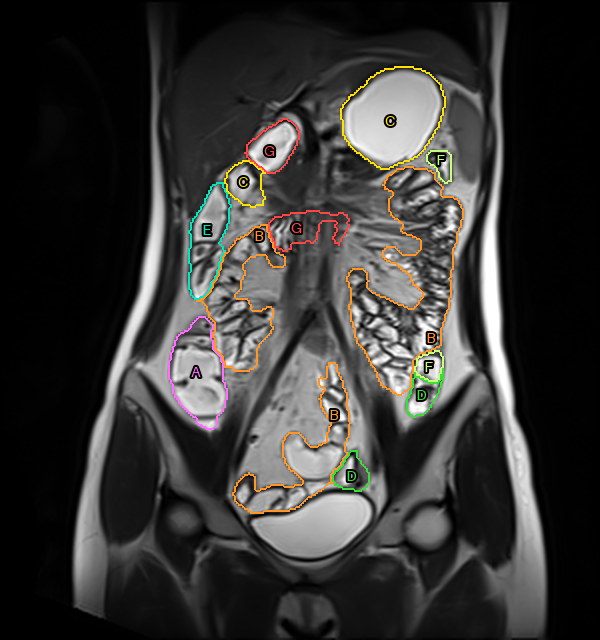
Coronal T2-weighted MRI of the abdomen and pelvis (MR enterography), with lettered outlines.
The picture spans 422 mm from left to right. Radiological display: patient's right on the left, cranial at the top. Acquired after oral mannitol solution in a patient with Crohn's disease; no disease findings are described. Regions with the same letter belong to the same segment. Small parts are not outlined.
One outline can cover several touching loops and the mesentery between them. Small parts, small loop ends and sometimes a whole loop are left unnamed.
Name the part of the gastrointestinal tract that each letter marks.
A: ascending colon
B: small intestine (jejunum and ileum)
C: stomach
D: sigmoid colon
E: transverse colon
F: descending colon
G: duodenum